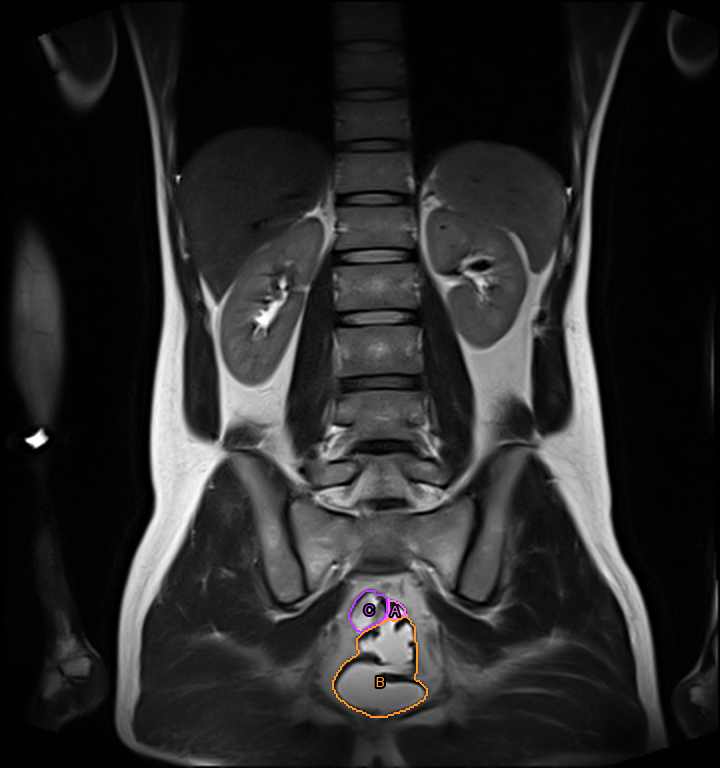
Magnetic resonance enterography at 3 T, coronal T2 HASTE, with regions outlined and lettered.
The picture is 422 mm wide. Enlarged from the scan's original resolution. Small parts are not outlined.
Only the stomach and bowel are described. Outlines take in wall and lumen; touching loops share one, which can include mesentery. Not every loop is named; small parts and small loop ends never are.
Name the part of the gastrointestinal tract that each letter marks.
A: sigmoid colon
B: rectum
C: small bowel